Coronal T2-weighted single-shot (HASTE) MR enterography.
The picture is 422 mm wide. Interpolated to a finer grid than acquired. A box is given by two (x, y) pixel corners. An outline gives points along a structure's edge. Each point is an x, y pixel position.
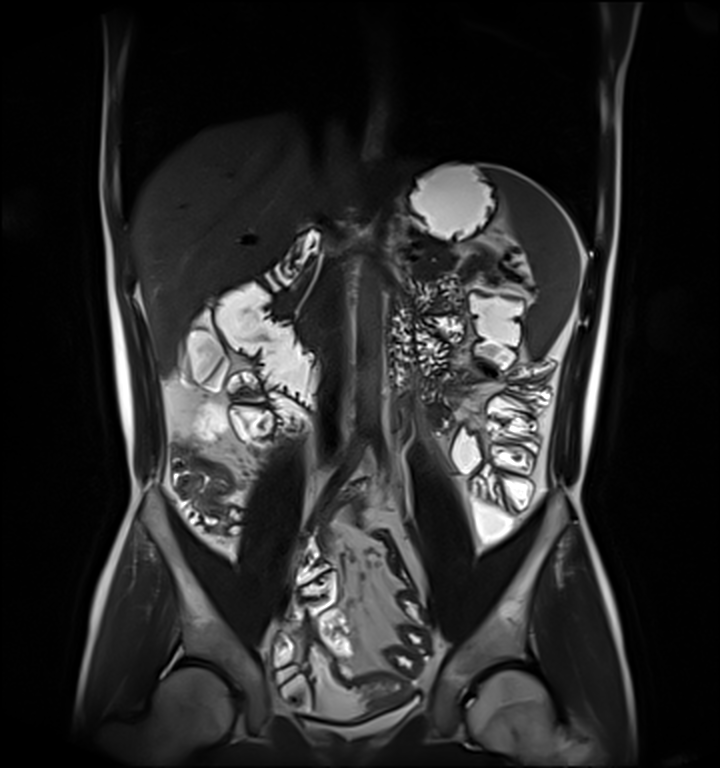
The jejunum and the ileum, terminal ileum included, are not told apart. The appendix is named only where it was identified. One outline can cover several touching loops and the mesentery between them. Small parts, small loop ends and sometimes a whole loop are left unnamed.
Seen on this image: the stomach on the patient's left, the duodenum on the patient's right, the small bowel on both sides of the midline, the cecum on the patient's right, the ascending colon on the patient's right, the transverse colon on the patient's right, the descending colon on the patient's left and the sigmoid colon.
The stomach is seen at box (406, 160)-(499, 245).
Duodenum: outline (310, 226) (321, 230) (321, 247) (313, 271) (280, 291) (273, 300) (273, 311) (291, 316) (305, 345) (317, 354) (319, 387) (315, 411) (308, 411) (281, 391) (266, 393) (252, 364) (224, 343) (212, 317) (214, 304) (224, 290) (257, 278) (284, 255) (298, 232).
Small bowel, 7 separate parts: outline (246, 368) (255, 372) (266, 394) (281, 392) (311, 412) (311, 423) (303, 433) (282, 437) (265, 449) (242, 443) (231, 429) (209, 443) (194, 435) (198, 412) (206, 404) (227, 406) (228, 396) (222, 391) (226, 378); box (202, 458)-(235, 497); outline (232, 502) (241, 508) (243, 519) (239, 535) (228, 547) (218, 543) (204, 526) (221, 522) (222, 518) (229, 516); outline (356, 476) (367, 476) (367, 485) (359, 492) (365, 500) (361, 527) (352, 525) (352, 506) (349, 499) (344, 501) (327, 524) (327, 553) (323, 557) (339, 576) (337, 605) (349, 622) (349, 637) (355, 650) (353, 667) (360, 674) (389, 672) (409, 681) (395, 701) (357, 723) (336, 725) (300, 713) (278, 695) (270, 665) (270, 644) (288, 607) (306, 538) (324, 527) (338, 498); outline (374, 528) (389, 530) (397, 544) (397, 551) (405, 562) (405, 569) (417, 586) (415, 589) (410, 587) (407, 581) (404, 583) (405, 579) (400, 579) (388, 569) (388, 554) (370, 537); outline (444, 272) (457, 272) (467, 290) (467, 337) (455, 352) (455, 363) (473, 368) (481, 381) (455, 410) (455, 427) (445, 435) (436, 435) (416, 397) (416, 380) (396, 389) (388, 377) (388, 330) (412, 319) (432, 287) (430, 280); outline (538, 360) (555, 362) (551, 401) (537, 420) (541, 445) (531, 472) (533, 493) (529, 505) (512, 513) (493, 501) (472, 495) (468, 480) (486, 461) (484, 402) (504, 385) (504, 376) (518, 364).
The cecum is seen at outline (174, 444) (191, 444) (201, 454) (201, 467) (207, 478) (205, 491) (223, 496) (229, 502) (231, 511) (221, 521) (203, 527) (188, 521) (182, 502) (170, 483) (170, 454).
Ascending colon: outline (202, 306) (213, 308) (211, 312) (213, 329) (203, 333) (196, 333) (185, 342) (185, 347) (182, 349) (182, 340) (188, 329) (188, 324) (192, 316).
The transverse colon is seen at outline (214, 328) (231, 358) (231, 369) (217, 393) (194, 385) (182, 363) (186, 342) (196, 334) (211, 332).
The descending colon appears in 2 parts: box (448, 422)-(483, 475); box (466, 278)-(527, 381).
The sigmoid colon occupies outline (404, 586) (417, 590) (419, 617) (433, 642) (433, 655) (421, 664) (421, 673) (415, 679) (402, 677) (400, 670) (382, 657) (384, 646) (402, 641) (394, 628) (406, 616) (396, 607) (394, 594).